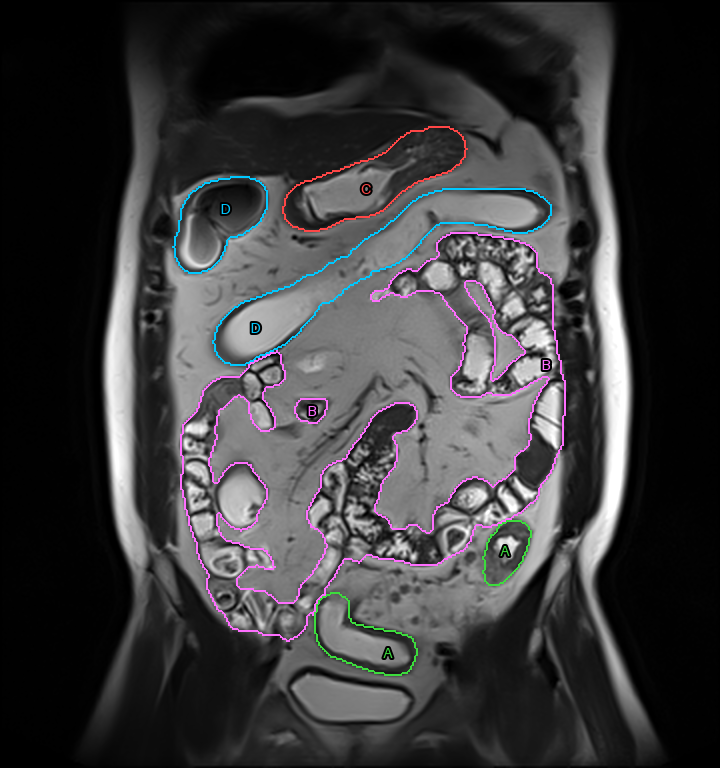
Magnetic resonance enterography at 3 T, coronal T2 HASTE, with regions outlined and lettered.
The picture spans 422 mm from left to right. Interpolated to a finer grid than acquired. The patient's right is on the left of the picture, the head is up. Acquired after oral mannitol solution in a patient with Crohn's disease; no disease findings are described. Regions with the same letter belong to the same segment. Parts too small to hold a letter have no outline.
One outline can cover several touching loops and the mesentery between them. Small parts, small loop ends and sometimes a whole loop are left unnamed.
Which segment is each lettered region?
A: sigmoid colon
B: small intestine (jejunum and ileum)
C: stomach
D: transverse colon